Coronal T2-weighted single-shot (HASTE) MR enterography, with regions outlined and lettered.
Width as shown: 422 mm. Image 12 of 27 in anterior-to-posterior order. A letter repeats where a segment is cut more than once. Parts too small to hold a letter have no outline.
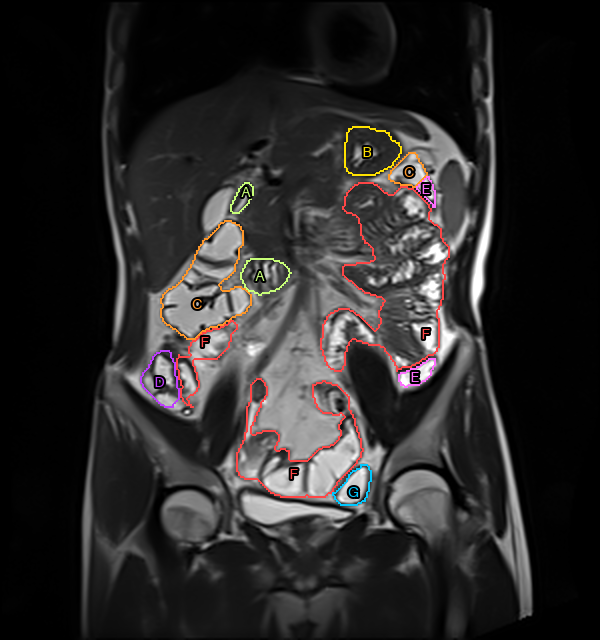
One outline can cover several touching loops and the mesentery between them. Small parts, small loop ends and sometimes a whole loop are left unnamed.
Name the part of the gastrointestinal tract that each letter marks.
A: duodenum
B: stomach
C: transverse colon
D: cecum
E: descending colon
F: jejunum/ileum
G: sigmoid colon